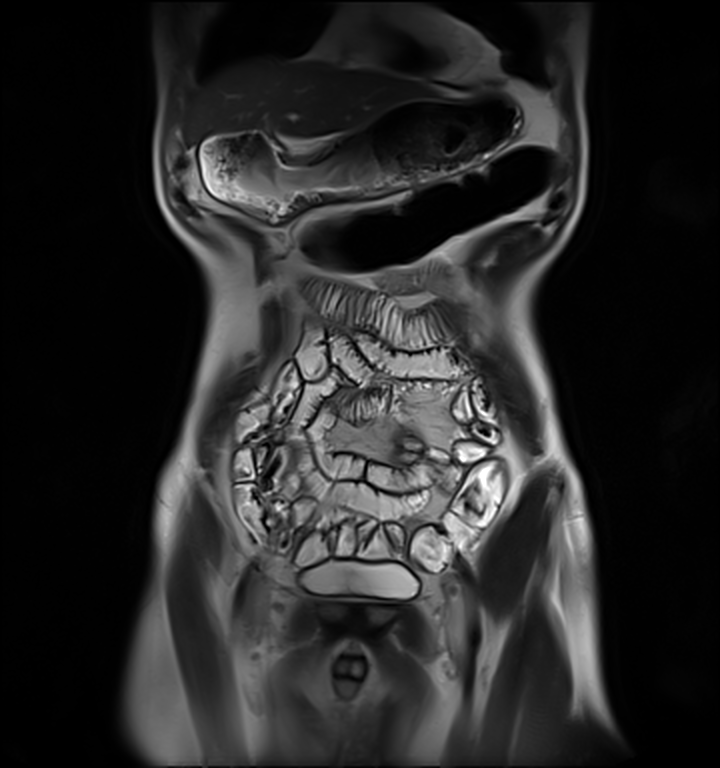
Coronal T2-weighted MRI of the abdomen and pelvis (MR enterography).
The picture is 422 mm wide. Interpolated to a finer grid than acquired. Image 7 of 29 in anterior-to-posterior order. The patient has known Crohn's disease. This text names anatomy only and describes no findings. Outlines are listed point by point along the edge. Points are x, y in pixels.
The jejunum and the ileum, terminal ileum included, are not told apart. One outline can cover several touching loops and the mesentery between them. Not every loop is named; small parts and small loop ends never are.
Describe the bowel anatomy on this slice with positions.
This slice shows the stomach on both sides of the midline, the small bowel on both sides of the midline, the transverse colon on both sides of the midline and the sigmoid colon on the patient's left.
Stomach: outline 480,90 501,90 517,100 523,110 521,135 475,169 381,199 320,205 281,227 272,227 233,207 218,205 204,193 196,171 198,140 212,132 261,130 275,136 290,156 305,158 396,102 424,94 461,98.
Small bowel: outline 438,256 449,262 449,271 441,279 451,284 451,299 461,302 467,310 469,345 495,404 503,439 491,457 480,459 467,470 451,497 437,487 431,490 425,509 405,528 405,553 385,561 328,559 313,567 298,567 289,557 254,539 236,517 230,491 230,456 236,447 238,414 268,391 276,372 296,347 306,311 300,295 304,278 319,276 371,288 378,285 376,272 380,268 392,272 419,270, minus the area inside outline 428,288 437,297 413,309 406,309 398,303 400,296 411,296 and outline 414,390 435,390 447,398 455,431 445,447 430,443 413,463 402,463 366,457 330,441 330,432 340,420 361,426 389,416 401,424 408,417 408,398.
Transverse colon: outline 516,144 543,144 557,154 557,177 549,189 515,213 450,237 411,263 359,273 330,271 310,263 298,247 298,232 310,220 397,202 416,188 475,170.
The sigmoid colon lies in 2 separate regions: outline 402,428 421,436 429,444 413,463 392,461 394,438; outline 484,458 503,458 511,466 511,487 503,496 497,515 479,530 471,547 454,555 441,573 424,573 410,565 406,559 408,524 437,522 462,480.